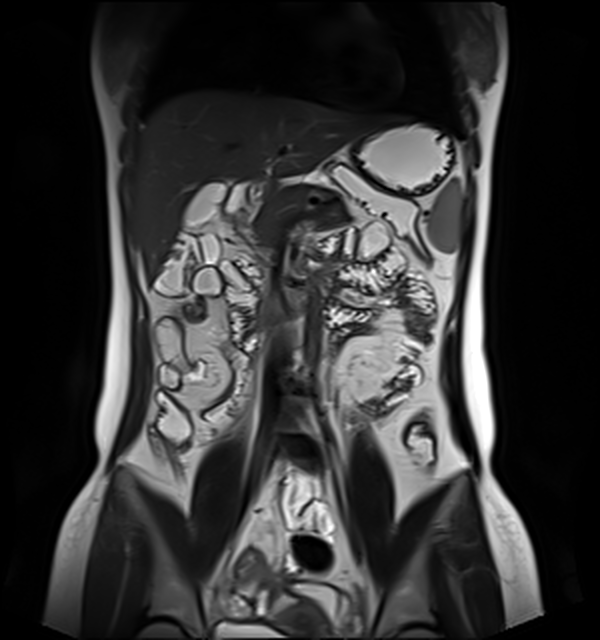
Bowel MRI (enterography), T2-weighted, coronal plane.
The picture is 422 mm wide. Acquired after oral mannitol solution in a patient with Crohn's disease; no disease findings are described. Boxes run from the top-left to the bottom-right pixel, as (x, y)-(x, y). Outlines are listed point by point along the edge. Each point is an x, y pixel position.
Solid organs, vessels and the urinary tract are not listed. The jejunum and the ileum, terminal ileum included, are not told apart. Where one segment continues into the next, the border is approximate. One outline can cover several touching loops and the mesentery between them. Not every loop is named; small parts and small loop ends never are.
Seen on this image: the stomach on the patient's left, the duodenum on both sides of the midline, the small bowel on both sides of the midline, the appendix on the patient's right, the ascending colon on the patient's right, the transverse colon on both sides of the midline, the descending colon on the patient's left and the sigmoid colon.
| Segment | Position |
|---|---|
| stomach | box (350, 122)-(455, 197) |
| duodenum | outline (262, 176) (279, 180) (279, 185) (265, 196) (263, 209) (254, 215) (251, 209) (242, 207) (224, 219) (220, 206) (228, 188) (238, 180) (255, 180); box (314, 226)-(357, 261) |
| small bowel | outline (162, 316) (175, 316) (181, 320) (185, 328) (185, 355) (190, 360) (203, 358) (207, 362) (205, 377) (201, 381) (184, 377) (183, 385) (177, 391) (169, 392) (176, 402) (185, 404) (195, 424) (193, 445) (180, 445) (173, 439) (164, 439) (156, 423) (158, 404) (154, 396) (158, 391) (158, 366) (162, 360) (154, 328); outline (248, 248) (261, 262) (263, 291) (257, 310) (261, 341) (251, 354) (249, 381) (239, 415) (233, 421) (224, 419) (210, 423) (200, 417) (200, 412) (232, 381) (232, 372) (222, 355) (222, 346) (228, 343) (230, 335) (226, 319) (228, 304) (221, 295) (210, 297) (207, 300) (207, 319) (201, 323) (188, 323) (180, 313) (180, 306) (194, 297) (194, 268) (210, 264) (221, 266) (224, 260) (235, 262) (240, 256) (250, 255) (246, 251); outline (246, 546) (253, 546) (261, 552) (265, 565) (281, 582) (273, 597) (289, 594) (295, 598) (295, 603) (286, 605) (265, 621) (258, 619) (257, 611) (245, 617) (228, 617) (218, 607) (218, 586) (222, 580) (234, 583) (236, 560); box (278, 466)-(335, 539); box (282, 554)-(303, 583); outline (374, 220) (387, 228) (393, 243) (407, 256) (409, 267) (421, 272) (433, 286) (437, 321) (433, 326) (433, 343) (415, 360) (423, 368) (423, 381) (412, 387) (407, 399) (389, 415) (360, 427) (354, 423) (360, 417) (358, 406) (368, 398) (383, 398) (388, 393) (386, 384) (400, 369) (396, 356) (406, 339) (404, 312) (397, 307) (384, 307) (369, 322) (371, 331) (367, 335) (346, 339) (335, 353) (330, 349) (336, 287) (332, 264) (352, 259) (358, 228) |
| appendix | outline (168, 444) (171, 444) (175, 448) (175, 455) (179, 460) (179, 465) (183, 472) (183, 481) (181, 483) (176, 481) (174, 470) (170, 467) (170, 458) (168, 457) (168, 450) (166, 449) |
| ascending colon | outline (152, 428) (157, 428) (161, 432) (161, 437) (164, 442) (166, 440) (173, 440) (180, 446) (182, 444) (189, 444) (193, 448) (193, 451) (188, 451) (181, 457) (178, 457) (176, 455) (176, 448) (171, 443) (168, 443) (165, 446) (167, 453) (156, 455) (150, 449) (150, 444) (148, 443) (148, 432) |
| transverse colon | outline (180, 230) (192, 234) (217, 234) (221, 238) (221, 259) (219, 263) (193, 268) (191, 293) (187, 297) (164, 297) (152, 289) (152, 282); outline (334, 162) (347, 164) (364, 184) (378, 192) (413, 198) (421, 206) (417, 223) (410, 219) (394, 231) (387, 221) (368, 213) (357, 199) (334, 183) (330, 175) |
| descending colon | outline (410, 220) (417, 224) (417, 231) (431, 254) (431, 265) (426, 265) (412, 246) (396, 235) (400, 226); box (400, 410)-(439, 473) |
| sigmoid colon | outline (308, 578) (329, 582) (353, 594) (355, 623) (349, 631) (332, 631) (328, 616) (315, 603) (290, 593) (284, 587) (293, 586) (298, 580) (303, 582); box (290, 534)-(335, 575) |